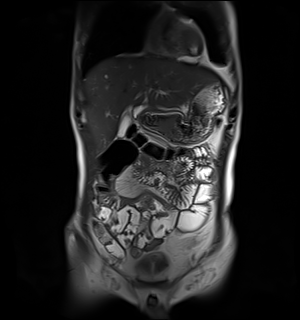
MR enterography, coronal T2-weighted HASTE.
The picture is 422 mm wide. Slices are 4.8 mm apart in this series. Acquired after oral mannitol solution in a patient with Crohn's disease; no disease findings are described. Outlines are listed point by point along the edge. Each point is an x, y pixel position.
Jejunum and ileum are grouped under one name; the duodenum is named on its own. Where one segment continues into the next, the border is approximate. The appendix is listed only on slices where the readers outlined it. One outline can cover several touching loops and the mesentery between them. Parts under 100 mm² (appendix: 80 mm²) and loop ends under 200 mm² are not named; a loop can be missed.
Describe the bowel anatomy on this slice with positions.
Seen on this image: the stomach, the duodenum, the small intestine (jejunum and ileum) on both sides and the transverse colon on both sides.
The stomach lies at outline (215, 80) (219, 80) (224, 84) (226, 106) (222, 113) (218, 114) (214, 118) (214, 128) (212, 130) (212, 133) (205, 140) (196, 142) (192, 145) (175, 145) (157, 134) (144, 130) (140, 126) (137, 119) (138, 115) (152, 106) (163, 111) (178, 110) (186, 117) (193, 96) (201, 87).
Duodenum: outline (137, 103) (148, 103) (149, 106) (147, 109) (138, 114) (137, 117) (134, 119) (132, 116) (132, 107) (134, 104).
Small intestine (jejunum and ileum): outline (116, 139) (128, 139) (136, 145) (140, 153) (144, 153) (156, 161) (161, 161) (165, 158) (175, 155) (180, 155) (182, 157) (187, 156) (191, 159) (205, 158) (208, 163) (211, 162) (210, 165) (215, 171) (216, 175) (216, 179) (211, 183) (215, 187) (215, 193) (212, 199) (209, 201) (211, 205) (209, 218) (200, 229) (192, 233) (179, 233) (174, 228) (160, 244) (151, 250) (143, 251) (138, 257) (133, 257) (130, 254) (130, 250) (126, 248) (125, 256) (122, 259) (118, 259) (105, 249) (93, 230) (92, 221) (100, 221) (94, 216) (92, 201) (95, 196) (95, 186) (98, 184) (98, 156), minus the area inside outline (131, 165) (132, 167) (131, 176) (139, 184) (154, 188) (158, 194) (152, 192) (147, 188) (143, 189) (135, 197) (131, 198) (118, 194) (115, 190) (114, 184) (122, 174) (122, 172), outline (170, 181) (173, 181) (177, 185) (178, 185) (178, 188) (177, 188) (177, 187) (175, 185) (170, 183) (169, 182) and outline (113, 211) (115, 211) (115, 214) (114, 215) (114, 216) (113, 217) (112, 217) (112, 214) (113, 213).
The transverse colon lies at outline (131, 123) (137, 126) (137, 131) (145, 135) (149, 142) (155, 143) (168, 149) (170, 147) (186, 148) (195, 146) (197, 144) (209, 142) (212, 149) (215, 152) (213, 160) (208, 162) (205, 157) (191, 158) (187, 155) (182, 156) (180, 154) (175, 154) (162, 159) (153, 158) (144, 152) (140, 152) (140, 149) (137, 145) (128, 138) (126, 138) (124, 135) (126, 127).